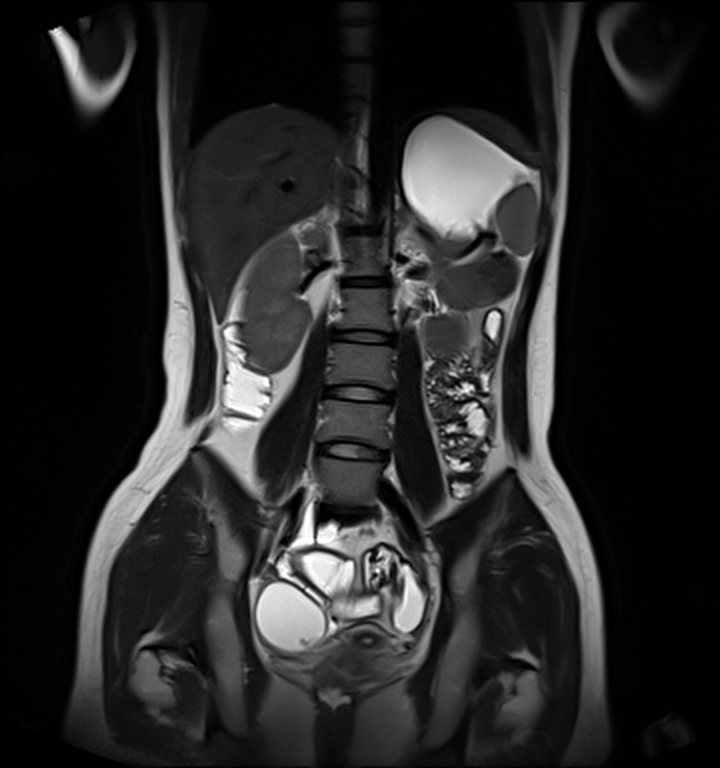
MR enterography, coronal T2-weighted HASTE.
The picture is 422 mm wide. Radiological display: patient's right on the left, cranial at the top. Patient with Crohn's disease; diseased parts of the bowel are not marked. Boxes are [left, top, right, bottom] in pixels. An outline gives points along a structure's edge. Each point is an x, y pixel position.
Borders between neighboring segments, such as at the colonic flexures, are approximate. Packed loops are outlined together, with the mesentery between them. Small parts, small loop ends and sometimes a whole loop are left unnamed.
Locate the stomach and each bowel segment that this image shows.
Stomach: box [398, 112, 535, 243].
The small intestine (jejunum and ileum) lies in 2 separate regions: outline 308,500 313,500 314,528 324,520 337,520 345,528 345,533 333,541 314,543 291,554 291,563 303,581 329,604 331,615 339,624 335,637 326,637 328,624 322,608 305,591 283,579 276,579 272,571 276,552 296,535; outline 460,354 469,358 471,373 456,377 449,383 471,380 475,384 475,397 471,399 483,404 487,410 487,431 473,452 473,461 479,468 477,477 471,473 450,473 440,449 442,422 455,420 461,424 458,408 466,400 448,401 445,395 436,391 433,401 426,401 426,360 433,360 431,375 437,378 437,386 446,383 444,368.
The ascending colon occupies box [218, 324, 271, 429].
The descending colon is seen at outline 488,308 499,308 505,316 505,323 499,336 499,351 493,366 491,395 495,396 497,402 495,433 491,447 485,452 487,461 480,471 474,456 486,437 490,414 486,406 480,403 480,388 476,374 482,367 482,356 486,349 482,320.
The sigmoid colon lies in 2 separate regions: box [292, 542, 427, 633]; box [448, 474, 479, 497].
The rectum is seen at box [316, 674, 353, 711].